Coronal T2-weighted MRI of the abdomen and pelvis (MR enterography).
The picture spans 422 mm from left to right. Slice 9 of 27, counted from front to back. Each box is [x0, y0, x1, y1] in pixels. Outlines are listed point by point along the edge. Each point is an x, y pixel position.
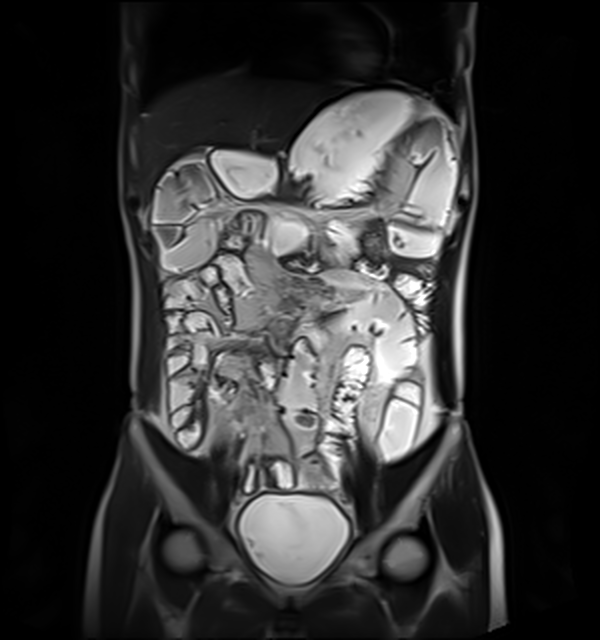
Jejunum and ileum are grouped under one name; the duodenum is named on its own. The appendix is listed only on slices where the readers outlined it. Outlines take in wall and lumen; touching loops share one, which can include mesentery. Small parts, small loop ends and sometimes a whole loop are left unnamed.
The slice passes through the stomach on both sides, the jejunum/ileum on both sides, the ascending colon on the right side, the transverse colon on both sides, the descending colon on the left side and the sigmoid colon.
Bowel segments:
- Stomach: outline 372,84 403,86 415,92 423,106 417,125 403,136 403,141 397,146 397,155 389,160 389,167 375,194 375,203 353,209 302,209 289,201 242,203 230,197 210,173 206,154 214,146 249,146 283,156 294,134 322,102 350,88
- Jejunum/ileum: outline 240,210 261,210 265,215 261,231 255,236 257,243 252,243 243,254 255,291 249,297 233,300 235,333 248,344 267,340 278,356 283,358 287,354 289,357 273,397 263,389 258,389 257,393 250,389 248,376 254,375 252,358 247,353 234,357 225,373 237,378 237,395 223,407 211,401 207,404 209,417 205,437 190,453 176,443 166,413 166,330 162,321 160,282 166,276 183,276 209,264 220,249 228,220, not counting the area inside outline 208,298 211,298 213,300 215,307 219,310 219,313 221,314 221,319 218,319 213,313 210,313 207,309 200,307 202,305 202,302 205,302 and outline 198,334 205,334 210,340 231,338 231,345 224,345 223,347 212,349 207,343 194,341 194,336 197,336; box [240, 454, 309, 495]; outline 320,246 321,255 331,267 320,269 317,275 298,275 286,271 278,263 278,260 298,252 311,258; outline 326,288 331,288 339,296 339,301 343,302 345,305 337,311 332,311 327,317 324,317 318,323 316,320 324,310 331,310 336,307 335,303 330,303 328,301 328,298 324,293; outline 350,344 367,346 373,358 375,375 387,383 376,383 372,379 363,390 357,410 361,439 343,468 339,485 334,485 328,483 318,469 324,458 316,448 322,433 322,418 330,411 332,392 342,369 340,358; outline 376,218 383,220 385,224 385,245 390,254 410,260 433,258 437,268 437,291 431,304 433,325 431,333 419,342 415,361 418,324 412,317 406,300 383,281 350,267 362,257 364,230 368,227 368,222
- Ascending colon: outline 194,162 203,164 219,196 217,203 209,209 194,209 188,203 176,175 176,168
- Transverse colon: outline 168,170 175,170 187,203 194,210 201,210 188,224 202,214 219,212 227,216 225,233 215,255 205,265 179,275 166,273 158,265 156,246 148,233 146,221 154,184; box [256, 210, 361, 267]; outline 432,116 441,118 451,135 433,148 429,161 421,168 401,205 391,211 380,211 376,207 376,194 390,167 390,160 398,155 398,146 404,141 404,136 418,122
- Descending colon: box [374, 366, 425, 463]; outline 448,136 451,136 455,153 461,160 461,187 453,202 443,245 431,259 394,255 386,245 386,222 400,209 422,168 430,161 434,148
- Sigmoid colon: outline 328,268 351,268 393,288 405,300 409,315 417,324 417,341 411,363 393,378 394,387 393,379 384,381 376,375 374,358 365,335 327,330 329,343 317,352 319,365 313,388 317,413 321,416 321,433 315,449 321,454 323,463 312,467 292,457 290,440 278,421 274,392 290,357 288,346 294,330 304,322 319,324 346,305 332,286 326,285 318,275 320,270